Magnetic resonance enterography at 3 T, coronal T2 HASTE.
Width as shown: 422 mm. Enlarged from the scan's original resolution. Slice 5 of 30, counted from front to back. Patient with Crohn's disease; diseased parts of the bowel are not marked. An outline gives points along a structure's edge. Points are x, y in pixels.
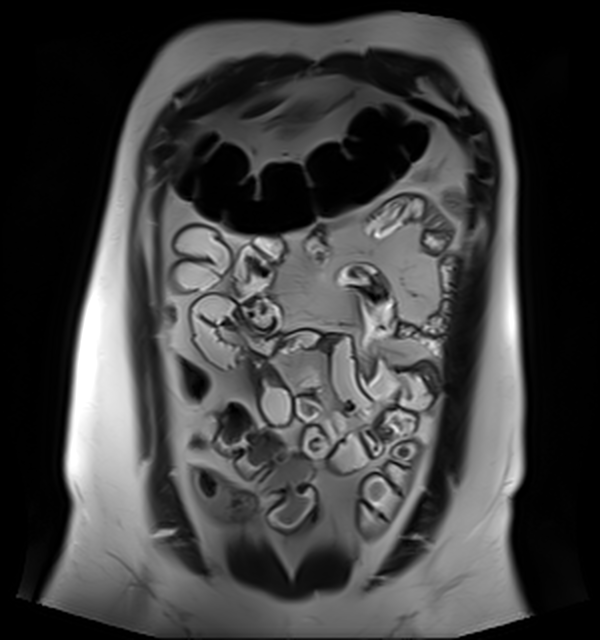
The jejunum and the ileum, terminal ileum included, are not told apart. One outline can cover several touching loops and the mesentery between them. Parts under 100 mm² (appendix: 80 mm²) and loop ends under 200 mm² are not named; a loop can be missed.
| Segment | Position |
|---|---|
| stomach | outline (300, 100) (315, 102) (319, 115) (309, 123) (292, 125) (286, 119) (286, 112) |
| small intestine | outline (400, 192) (425, 196) (453, 224) (455, 235) (449, 251) (461, 258) (459, 285) (441, 359) (436, 359) (415, 339) (388, 337) (379, 345) (385, 359) (394, 366) (409, 366) (422, 358) (433, 360) (443, 372) (443, 385) (433, 407) (421, 416) (415, 433) (394, 439) (381, 457) (370, 461) (363, 469) (349, 475) (336, 475) (321, 461) (312, 461) (298, 449) (302, 424) (297, 419) (287, 427) (270, 427) (264, 423) (258, 411) (258, 386) (245, 367) (222, 371) (210, 365) (192, 345) (188, 306) (200, 294) (182, 295) (172, 289) (170, 266) (178, 259) (172, 249) (172, 238) (182, 226) (194, 222) (215, 228) (234, 252) (256, 236) (281, 236) (289, 251) (277, 268) (269, 293) (283, 308) (283, 329) (345, 332) (351, 334) (357, 344) (362, 335) (358, 292) (340, 287) (334, 281) (336, 272) (346, 264) (375, 264) (389, 282) (391, 295) (397, 302) (397, 315) (406, 322) (421, 324) (440, 303) (438, 260) (420, 249) (422, 226) (419, 223) (408, 223) (381, 241) (368, 237) (362, 229) (366, 216) (374, 208), excluding the area inside outline (226, 276) (229, 278) (227, 289) (225, 291) (216, 291) (214, 288), outline (312, 350) (325, 354) (327, 373) (324, 377) (321, 371) (310, 369) (299, 380) (297, 391) (292, 391) (272, 365) (272, 360) (278, 356), outline (326, 386) (329, 386) (333, 397) (339, 402) (339, 407) (327, 417) (320, 419) (324, 411) (322, 396) (326, 391), outline (376, 404) (385, 404) (385, 407) (383, 409) (380, 409) (377, 413) (374, 413) (374, 408) (376, 407) and outline (352, 418) (361, 420) (361, 425) (355, 429) (350, 429) (350, 420); outline (176, 356) (187, 358) (209, 376) (209, 391) (199, 403) (190, 403) (180, 391) (180, 372); outline (316, 224) (329, 226) (329, 257) (323, 261) (310, 257) (302, 247) (304, 238); outline (448, 190) (457, 190) (463, 198) (459, 215) (450, 213) (442, 205) (442, 196) |
| transverse colon | outline (384, 102) (405, 108) (414, 118) (431, 120) (433, 133) (425, 155) (409, 168) (405, 177) (369, 205) (337, 217) (320, 217) (309, 227) (291, 233) (234, 235) (200, 217) (174, 191) (174, 178) (184, 169) (192, 144) (204, 132) (213, 130) (224, 142) (241, 146) (249, 156) (251, 173) (257, 176) (268, 162) (301, 162) (316, 144) (324, 140) (339, 140) (350, 118) (360, 108) |
| descending colon | outline (412, 438) (421, 442) (423, 455) (413, 468) (415, 485) (390, 521) (381, 509) (364, 503) (360, 497) (360, 482) (370, 472) (380, 471) (382, 464) (392, 455) (392, 446) |
| sigmoid colon | outline (234, 400) (251, 404) (259, 412) (265, 427) (285, 442) (290, 454) (295, 452) (309, 460) (313, 468) (313, 477) (309, 481) (319, 496) (319, 519) (313, 527) (291, 535) (274, 531) (266, 523) (264, 514) (278, 496) (262, 493) (259, 477) (244, 477) (227, 457) (215, 451) (184, 449) (184, 440) (190, 430) (201, 428) (213, 434) (218, 410); outline (190, 462) (201, 462) (216, 472) (225, 470) (232, 478) (243, 482) (255, 498) (257, 513) (245, 521) (222, 525) (220, 518) (202, 503) (188, 483) (184, 466); outline (358, 498) (364, 504) (381, 510) (383, 517) (389, 520) (387, 529) (375, 539) (364, 539) (356, 529) |